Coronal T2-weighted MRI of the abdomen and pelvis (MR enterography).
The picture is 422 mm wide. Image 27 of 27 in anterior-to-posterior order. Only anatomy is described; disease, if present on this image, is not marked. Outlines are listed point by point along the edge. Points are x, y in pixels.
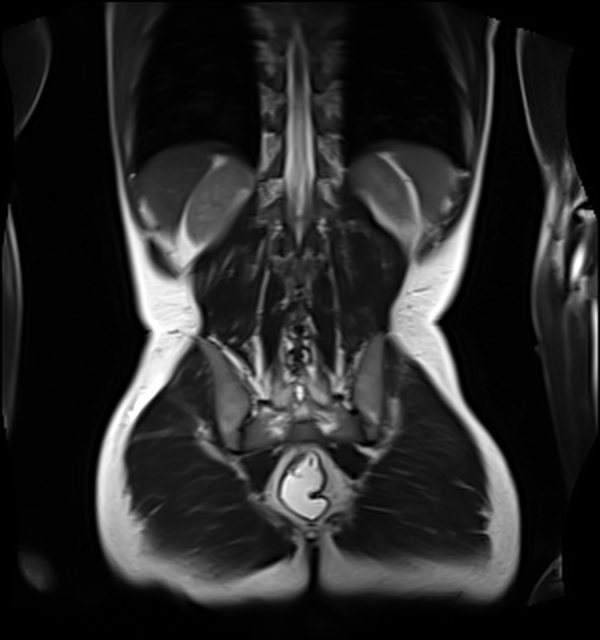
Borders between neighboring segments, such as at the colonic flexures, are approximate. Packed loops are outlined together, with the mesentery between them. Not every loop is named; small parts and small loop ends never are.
This slice shows the rectum.
The rectum occupies outline (304, 452) (319, 454) (327, 472) (323, 495) (329, 498) (331, 505) (315, 521) (306, 521) (290, 513) (276, 497) (276, 486) (284, 468) (294, 456).